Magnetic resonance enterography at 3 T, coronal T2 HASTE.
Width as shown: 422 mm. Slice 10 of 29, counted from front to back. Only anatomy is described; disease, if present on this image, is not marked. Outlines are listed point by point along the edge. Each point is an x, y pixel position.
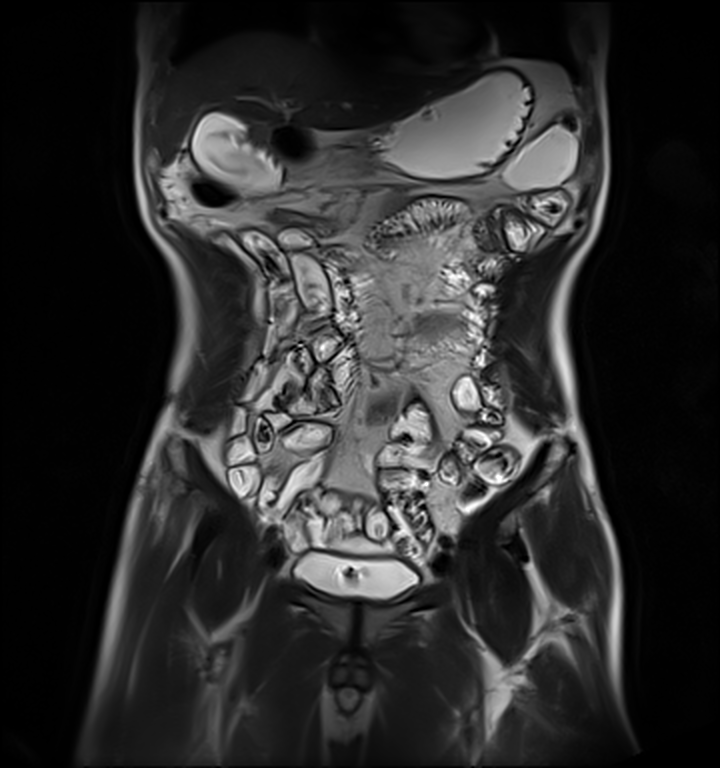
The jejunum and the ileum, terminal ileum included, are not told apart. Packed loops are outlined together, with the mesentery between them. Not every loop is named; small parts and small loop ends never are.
Gastrointestinal tract on this slice:
- Stomach: outline 214,108 241,118 253,130 253,139 260,146 267,146 285,164 285,183 279,197 265,203 246,201 237,191 226,189 221,181 202,177 192,167 188,157 192,122 200,112; outline 496,66 519,70 533,84 535,105 519,143 493,173 463,185 432,185 388,171 376,161 366,143 372,130
- Duodenum: outline 284,122 297,124 311,134 315,151 309,159 284,163 267,145 260,145 254,139 254,132 261,134
- Small intestine: outline 274,208 343,220 341,229 323,241 355,252 353,269 367,276 367,285 359,298 359,371 349,399 331,420 337,435 329,448 323,483 328,488 383,500 385,513 397,528 393,532 395,553 292,553 280,528 262,523 254,508 228,487 220,448 242,376 256,355 258,330 248,300 260,272 247,255 218,239 218,234 248,226 275,234 284,226 264,219 264,214, minus the area inside outline 276,442 284,450 301,456 285,473 262,465 262,456 269,454; outline 558,190 569,196 563,221 512,263 499,280 493,347 507,392 503,441 480,453 463,472 461,483 452,487 434,477 434,464 440,448 449,448 468,421 454,409 450,388 458,376 472,371 474,348 466,341 464,331 462,310 466,300 446,295 440,270 452,260 467,264 478,250 472,247 465,255 444,251 420,231 395,240 395,257 382,257 366,245 366,238 378,221 378,214 394,196 463,198 472,212 489,212 496,204 515,202 518,196
- Transverse colon: outline 194,172 202,178 221,182 226,190 237,192 245,201 227,209 198,205 188,189 188,176; outline 560,110 573,110 581,122 581,159 575,177 553,191 514,193 498,177 502,164
- Sigmoid colon: outline 382,398 395,402 395,413 383,423 370,423 368,408; outline 412,398 419,398 429,408 439,430 433,481 423,492 425,509 435,528 435,541 419,563 410,563 394,547 394,532 398,528 376,491 374,475 374,456 390,441 390,424; outline 500,444 519,448 519,471 509,481 500,483 497,493 487,503 471,513 462,513 456,504 462,488 472,477 474,462 486,450